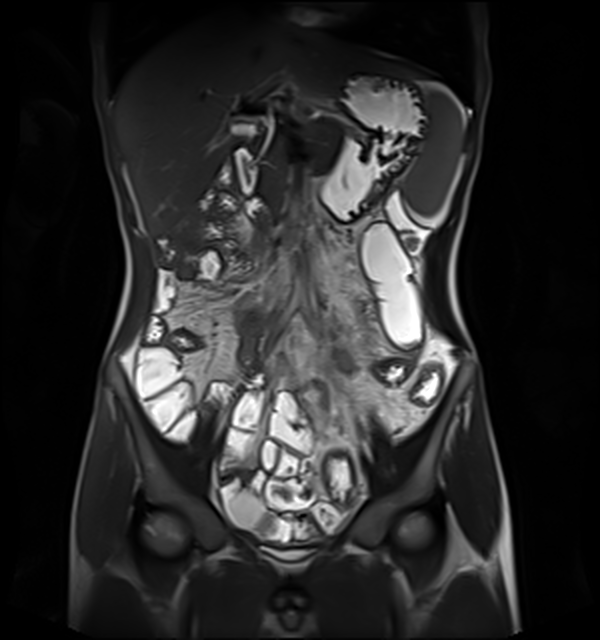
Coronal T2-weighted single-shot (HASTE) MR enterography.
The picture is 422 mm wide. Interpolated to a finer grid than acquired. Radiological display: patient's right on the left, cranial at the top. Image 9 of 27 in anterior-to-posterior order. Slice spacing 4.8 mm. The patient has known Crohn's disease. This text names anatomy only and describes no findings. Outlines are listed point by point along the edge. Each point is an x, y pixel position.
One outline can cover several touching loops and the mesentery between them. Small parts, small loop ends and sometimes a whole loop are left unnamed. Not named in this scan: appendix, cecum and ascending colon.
Seen on this image: the stomach on the left side, the jejunum/ileum on both sides, the transverse colon on the left side, the descending colon on the left side and the sigmoid colon on the left side.
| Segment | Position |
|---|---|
| stomach | outline 354,72 395,76 417,84 429,116 429,127 425,137 415,144 411,161 391,182 379,203 355,223 342,225 318,203 316,190 322,176 332,167 346,136 355,136 362,142 367,142 370,137 334,103 338,88 |
| jejunum/ileum | outline 242,144 257,152 257,193 273,214 273,223 265,233 256,231 243,213 237,218 241,247 253,258 255,267 245,275 224,273 215,283 182,281 174,267 173,299 176,296 177,299 165,314 165,321 170,330 183,326 205,342 203,349 183,358 183,375 193,382 197,402 210,380 240,381 242,376 236,361 238,342 242,337 240,320 250,304 259,308 259,315 263,318 259,367 267,378 267,403 255,430 253,453 266,437 266,422 272,409 270,396 276,390 291,390 311,420 315,434 313,467 317,472 313,485 321,495 289,514 289,533 294,538 315,536 309,541 264,541 251,529 232,523 224,513 218,499 216,462 224,443 229,409 220,409 215,415 202,411 191,437 185,443 186,440 182,439 177,445 172,445 164,441 162,434 150,423 134,389 134,344 152,305 150,290 158,265 154,238 178,213 180,202 203,186 230,152, not counting the area inside outline 238,386 239,386 239,391 241,392 241,393 237,396 237,399 235,400 235,403 234,403 234,398 236,397 236,392 235,391 230,391 230,390 231,390 232,388 237,388; outline 334,350 345,350 349,354 351,363 357,368 357,375 353,379 348,379 330,361 330,354 |
| transverse colon | outline 378,218 383,218 393,230 417,274 425,306 425,325 423,341 415,351 402,351 390,343 380,331 376,316 364,317 356,305 360,298 374,299 360,267 360,242 366,228; outline 364,320 371,324 371,339 383,352 384,358 406,354 417,358 413,373 399,387 386,387 370,373 374,360 360,345 360,324 |
| descending colon | outline 394,188 401,190 401,199 409,217 423,222 433,234 427,249 415,262 417,273 398,236 386,223 384,210 380,211 384,198; outline 424,364 443,366 447,374 445,387 435,399 414,391 420,366 |
| sigmoid colon | outline 332,450 347,452 353,458 357,499 347,515 334,511 320,497 318,462; outline 412,392 433,400 433,405 431,407 418,407 410,399 |